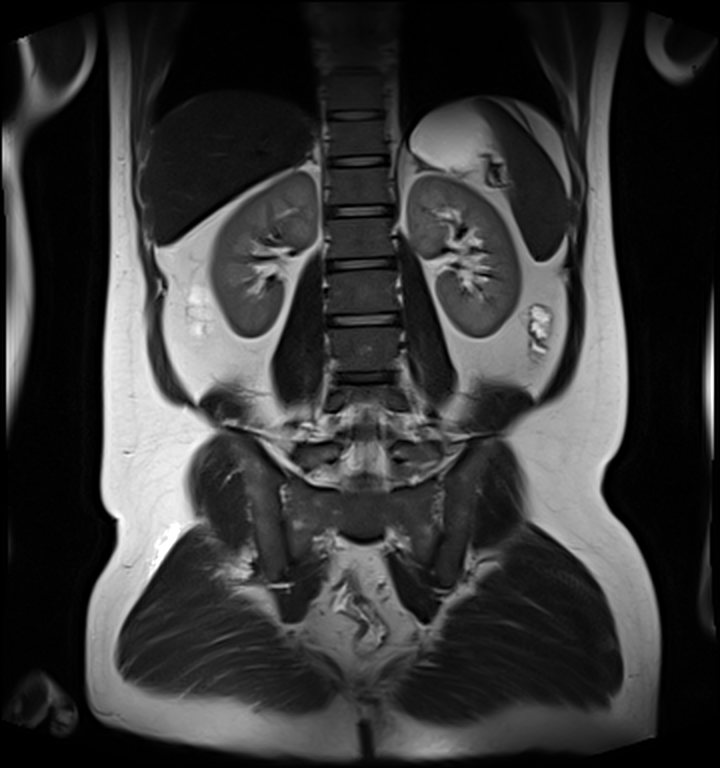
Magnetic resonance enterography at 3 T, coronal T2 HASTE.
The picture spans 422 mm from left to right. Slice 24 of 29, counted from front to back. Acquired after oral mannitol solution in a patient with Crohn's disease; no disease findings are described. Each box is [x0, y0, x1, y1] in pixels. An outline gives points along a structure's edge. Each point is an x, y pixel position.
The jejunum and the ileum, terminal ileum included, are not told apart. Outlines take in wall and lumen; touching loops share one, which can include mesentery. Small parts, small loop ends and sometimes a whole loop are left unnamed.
This slice shows the stomach to the left of the midline, the ascending colon to the right of the midline, the descending colon to the left of the midline, the sigmoid colon and the rectum.
Stomach: box [406, 100, 503, 175].
The ascending colon lies at box [186, 288, 205, 339].
Descending colon: box [528, 304, 553, 363].
Sigmoid colon: box [330, 570, 357, 601].
The rectum is seen at outline 358,590 389,628 387,641 367,655 354,649 354,636 360,624 353,617 336,613 330,607 330,600 349,600.